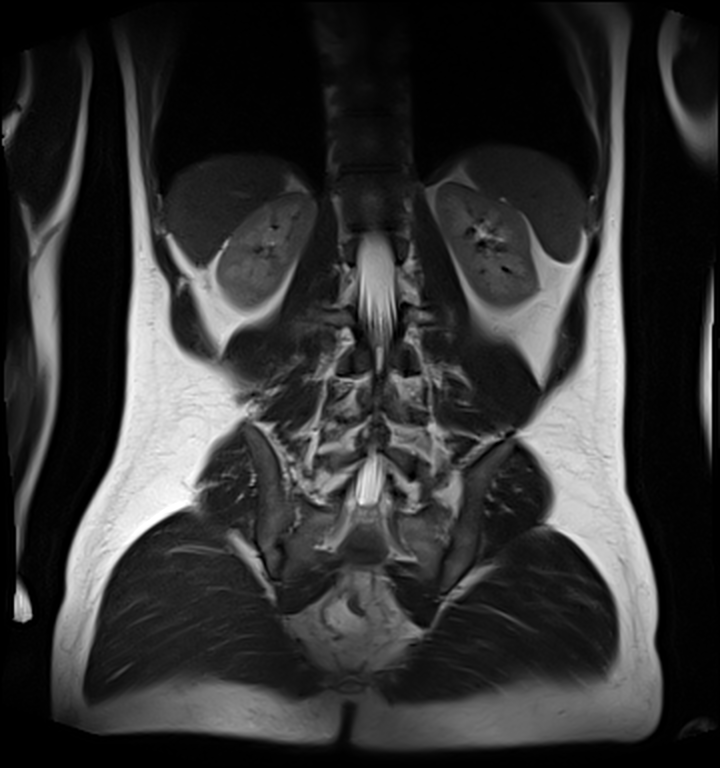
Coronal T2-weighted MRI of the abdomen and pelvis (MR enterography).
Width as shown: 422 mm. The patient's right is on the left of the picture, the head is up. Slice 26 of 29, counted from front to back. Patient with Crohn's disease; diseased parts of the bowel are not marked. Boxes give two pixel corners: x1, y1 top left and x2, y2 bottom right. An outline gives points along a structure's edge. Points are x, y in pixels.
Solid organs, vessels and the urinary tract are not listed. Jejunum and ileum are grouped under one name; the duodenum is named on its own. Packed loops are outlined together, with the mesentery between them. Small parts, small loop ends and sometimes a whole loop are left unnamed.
The rectum occupies box x1=320 y1=590 x2=367 y2=637.